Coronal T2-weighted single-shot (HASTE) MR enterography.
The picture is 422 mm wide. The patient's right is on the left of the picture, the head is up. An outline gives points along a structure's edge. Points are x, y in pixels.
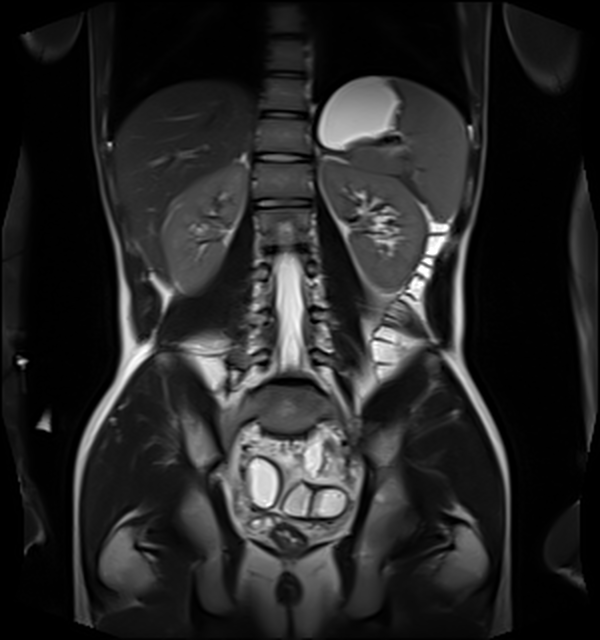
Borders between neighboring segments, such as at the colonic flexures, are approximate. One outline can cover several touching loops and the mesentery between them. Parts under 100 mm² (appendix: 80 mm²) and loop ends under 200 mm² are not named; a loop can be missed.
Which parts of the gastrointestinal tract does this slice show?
This slice shows the stomach on the left side, the small intestine, the descending colon on the left side, the sigmoid colon on both sides and the rectum.
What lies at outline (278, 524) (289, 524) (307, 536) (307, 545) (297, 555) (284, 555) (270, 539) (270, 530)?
Rectum.
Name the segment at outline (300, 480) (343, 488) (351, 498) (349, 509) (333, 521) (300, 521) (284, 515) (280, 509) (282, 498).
Sigmoid colon.
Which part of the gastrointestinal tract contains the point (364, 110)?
Stomach.
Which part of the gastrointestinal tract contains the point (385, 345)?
Descending colon.
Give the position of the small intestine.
Outline (312, 442) (321, 442) (323, 453) (339, 460) (337, 471) (320, 471) (312, 475) (304, 467) (304, 450).